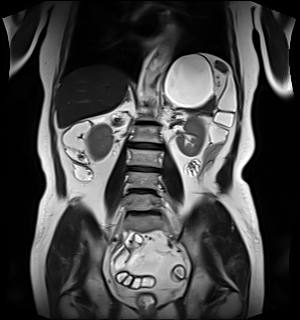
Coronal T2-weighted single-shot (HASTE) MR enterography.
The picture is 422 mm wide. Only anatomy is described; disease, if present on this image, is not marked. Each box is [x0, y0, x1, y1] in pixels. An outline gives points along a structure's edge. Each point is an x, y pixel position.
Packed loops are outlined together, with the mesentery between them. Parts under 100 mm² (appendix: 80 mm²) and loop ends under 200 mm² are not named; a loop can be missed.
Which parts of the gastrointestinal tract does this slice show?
This slice shows the stomach on the patient's left, the small intestine on both sides of the midline, the ascending colon on the patient's right, the descending colon on the patient's left, the sigmoid colon on both sides of the midline and the rectum.
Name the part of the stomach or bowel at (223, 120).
Descending colon.
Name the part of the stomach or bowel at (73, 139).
Ascending colon.
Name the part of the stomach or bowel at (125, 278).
Sigmoid colon.
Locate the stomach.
Box [162, 54, 213, 107].
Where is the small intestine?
Outline 130,232 139,234 143,238 143,242 140,246 132,250 130,257 123,268 117,272 110,265 110,257 116,246 122,243 127,234; box [184, 158, 202, 176].